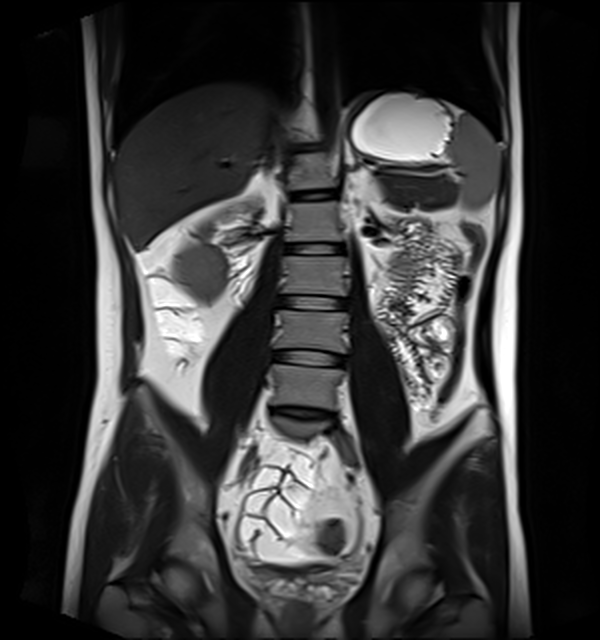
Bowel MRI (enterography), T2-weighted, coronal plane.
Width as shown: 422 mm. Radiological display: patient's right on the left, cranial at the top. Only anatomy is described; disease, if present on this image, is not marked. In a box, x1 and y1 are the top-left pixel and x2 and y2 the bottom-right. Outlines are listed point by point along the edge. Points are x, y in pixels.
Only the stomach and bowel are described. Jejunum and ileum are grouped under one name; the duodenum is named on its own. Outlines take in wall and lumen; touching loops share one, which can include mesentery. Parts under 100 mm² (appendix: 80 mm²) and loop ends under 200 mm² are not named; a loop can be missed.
Seen on this image: the stomach on the left side, the duodenum on the right side, the jejunum/ileum on both sides, the appendix on the right side, the ascending colon on the right side, the transverse colon on the right side, the descending colon on the left side, the sigmoid colon and the rectum.
{"stomach": "box x1=348 y1=90 x2=455 y2=163", "duodenum": "outline 244,212 251,216 249,223 241,227 228,227 219,240 224,248 255,244 249,258 249,263 255,270 255,279 249,295 234,307 228,299 230,264 224,250 212,242 218,231 218,222 229,224", "jejunum/ileum": "box x1=232 y1=446 x2=315 y2=561; box x1=362 y1=212 x2=461 y2=413", "appendix": "box x1=174 y1=358 x2=189 y2=377", "ascending colon": "outline 152,250 167,252 171,279 199,302 207,322 205,339 191,361 182,357 171,369 162,336 152,319 136,259 136,254", "transverse colon": "outline 174,222 185,226 199,240 195,247 182,251 175,258 175,263 170,261 167,249 138,249 149,244", "descending colon": "outline 460,218 485,226 487,247 471,276 471,297 463,312 463,373 455,393 441,408 437,421 430,423 428,414 438,395 438,388 444,383 452,367 452,348 456,333 456,278 466,273 466,262 470,255 470,242 460,233", "sigmoid colon": "box x1=314 y1=516 x2=345 y2=555", "rectum": "box x1=282 y1=602 x2=315 y2=639"}